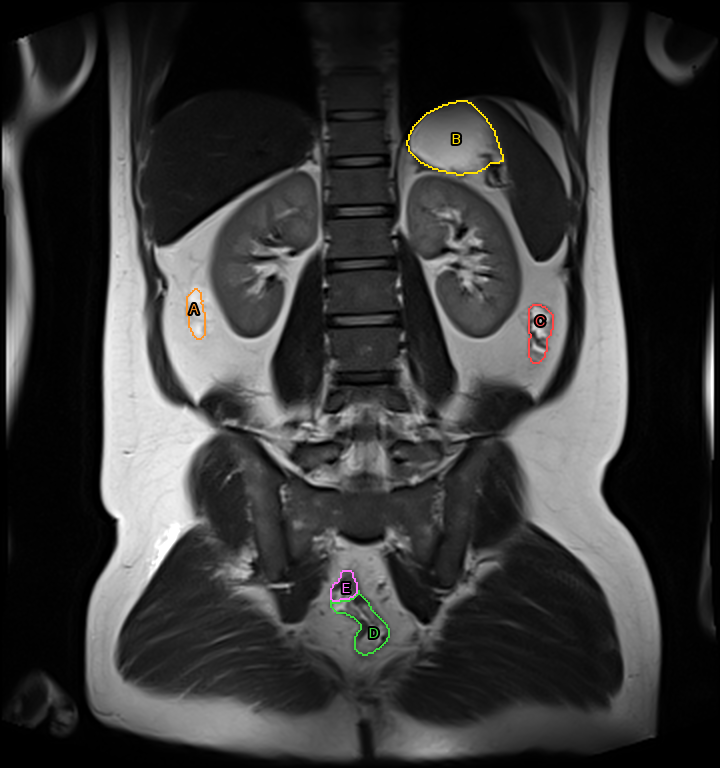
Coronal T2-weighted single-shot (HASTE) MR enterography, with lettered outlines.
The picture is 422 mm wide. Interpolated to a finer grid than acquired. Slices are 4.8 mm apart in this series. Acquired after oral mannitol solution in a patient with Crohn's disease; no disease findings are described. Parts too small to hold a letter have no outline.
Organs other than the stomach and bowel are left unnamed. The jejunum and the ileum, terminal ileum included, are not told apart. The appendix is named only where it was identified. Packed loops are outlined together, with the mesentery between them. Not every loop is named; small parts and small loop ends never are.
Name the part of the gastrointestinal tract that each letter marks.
A: ascending colon
B: stomach
C: descending colon
D: rectum
E: sigmoid colon